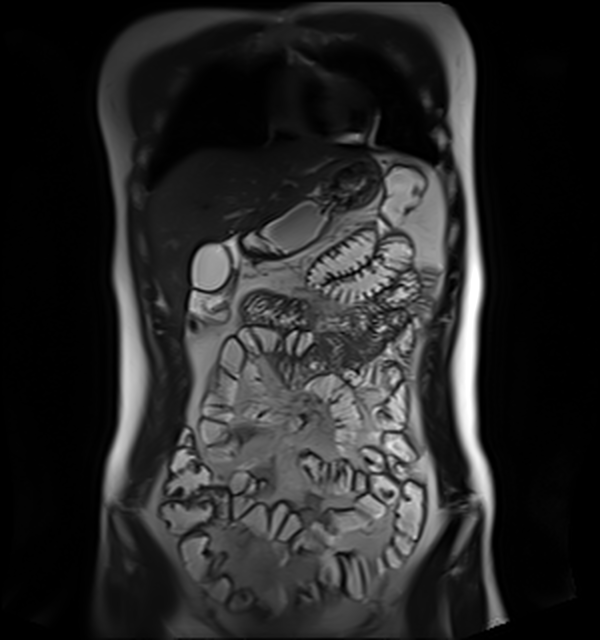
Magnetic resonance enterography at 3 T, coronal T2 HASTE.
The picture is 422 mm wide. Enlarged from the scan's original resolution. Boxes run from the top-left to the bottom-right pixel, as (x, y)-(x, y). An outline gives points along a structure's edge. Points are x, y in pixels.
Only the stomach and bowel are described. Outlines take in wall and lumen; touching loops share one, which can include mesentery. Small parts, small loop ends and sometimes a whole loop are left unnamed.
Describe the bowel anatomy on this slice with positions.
This slice shows the stomach on both sides of the midline, the small intestine (jejunum and ileum) on both sides of the midline, the cecum on the patient's right, the ascending colon on the patient's right, the transverse colon on both sides of the midline and the sigmoid colon on the patient's left.
The stomach is seen at outline (362, 154) (371, 156) (381, 168) (381, 185) (371, 203) (338, 215) (313, 245) (291, 257) (254, 263) (240, 253) (236, 238) (242, 232) (281, 214) (302, 198) (317, 196) (322, 186) (344, 164).
The small intestine (jejunum and ileum) occupies outline (370, 222) (380, 238) (398, 230) (405, 232) (415, 246) (413, 267) (416, 270) (431, 268) (437, 272) (437, 283) (431, 292) (433, 307) (417, 334) (407, 374) (409, 419) (405, 433) (417, 448) (419, 459) (411, 466) (409, 479) (401, 484) (397, 501) (389, 506) (381, 519) (376, 519) (363, 531) (350, 531) (335, 538) (329, 551) (339, 570) (339, 591) (331, 601) (321, 606) (313, 619) (300, 621) (289, 611) (281, 615) (266, 615) (255, 609) (232, 613) (214, 601) (202, 584) (186, 573) (178, 555) (178, 536) (166, 527) (158, 515) (158, 508) (170, 497) (168, 494) (185, 500) (198, 490) (216, 484) (225, 486) (236, 470) (249, 470) (253, 474) (260, 468) (271, 468) (277, 474) (277, 483) (271, 493) (265, 497) (255, 496) (258, 502) (268, 506) (278, 500) (287, 500) (294, 510) (301, 510) (310, 494) (319, 498) (320, 512) (326, 508) (349, 508) (354, 503) (351, 493) (338, 495) (332, 493) (329, 485) (314, 483) (298, 465) (298, 454) (302, 450) (311, 450) (326, 462) (347, 458) (354, 468) (365, 470) (360, 448) (366, 444) (377, 446) (380, 441) (380, 432) (370, 410) (386, 399) (388, 392) (385, 389) (358, 387) (355, 390) (363, 419) (355, 439) (343, 449) (338, 449) (334, 443) (334, 420) (328, 404) (311, 393) (288, 389) (265, 357) (257, 360) (259, 381) (250, 381) (245, 375) (239, 380) (233, 406) (235, 417) (229, 424) (232, 430) (249, 428) (253, 433) (247, 441) (239, 447) (208, 447) (200, 439) (198, 418) (200, 400) (220, 346) (242, 325) (238, 311) (240, 300) (250, 290) (267, 288) (290, 298) (303, 298) (322, 312) (333, 312) (336, 309) (333, 301) (317, 291) (306, 289) (306, 270) (324, 250), not counting the area inside outline (214, 524) (224, 528) (241, 524) (250, 534) (281, 544) (283, 549) (277, 558) (280, 568) (294, 554) (319, 554) (313, 579) (296, 583) (291, 589) (276, 583) (261, 593) (249, 587) (236, 587) (234, 580) (222, 571) (228, 554) (210, 547) (212, 538) (206, 528).
The cecum occupies outline (184, 426) (193, 430) (195, 447) (199, 454) (197, 463) (202, 466) (205, 464) (211, 470) (211, 483) (215, 485) (198, 489) (185, 499) (178, 499) (171, 493) (164, 493) (162, 486) (168, 476) (178, 471) (177, 467) (170, 467) (170, 462) (174, 457) (178, 434).
The ascending colon occupies box (186, 288)-(235, 335).
The transverse colon appears in 2 parts: outline (228, 238) (237, 242) (243, 260) (239, 264) (239, 287) (233, 297) (225, 291) (204, 293) (202, 290) (219, 290) (230, 279) (230, 266) (224, 251) (224, 242); box (376, 162)-(427, 235).
The sigmoid colon lies at outline (410, 478) (423, 482) (427, 488) (427, 519) (423, 535) (399, 569) (367, 582) (363, 599) (356, 601) (346, 597) (342, 593) (342, 568) (336, 554) (353, 550) (362, 556) (377, 556) (382, 551) (394, 531) (394, 510) (402, 484).